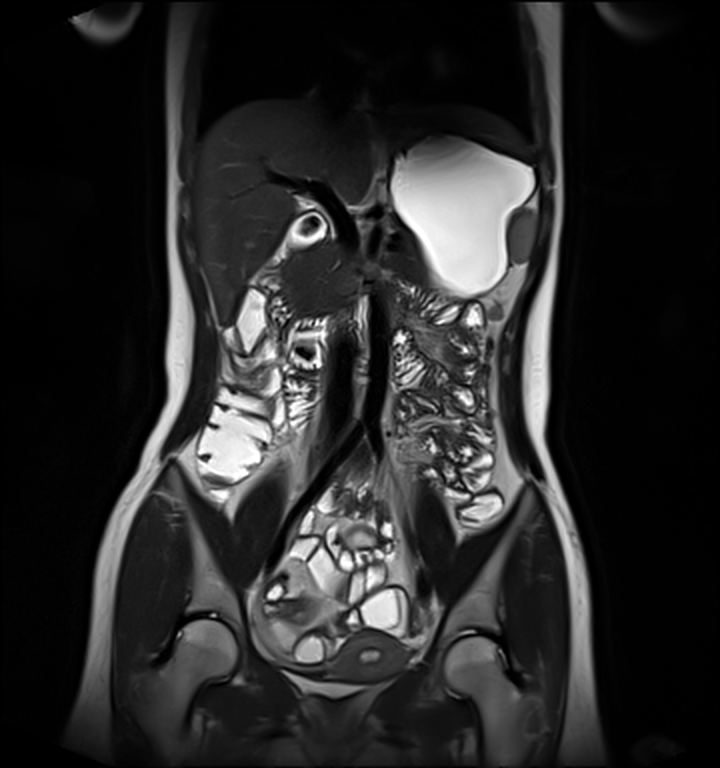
Bowel MRI (enterography), T2-weighted, coronal plane.
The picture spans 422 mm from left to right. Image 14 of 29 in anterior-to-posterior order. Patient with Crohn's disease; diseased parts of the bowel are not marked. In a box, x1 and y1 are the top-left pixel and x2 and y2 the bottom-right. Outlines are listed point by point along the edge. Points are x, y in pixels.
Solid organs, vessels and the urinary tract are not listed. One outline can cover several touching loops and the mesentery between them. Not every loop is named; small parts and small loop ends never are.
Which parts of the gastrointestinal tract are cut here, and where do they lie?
The stomach lies at box x1=388 y1=134 x2=539 y2=301.
Duodenum, 2 separate parts: outline 308,208 325,214 329,231 315,247 300,249 283,264 279,270 281,289 296,316 332,310 349,310 355,316 355,331 348,325 329,334 325,365 317,373 302,373 280,355 278,338 266,313 268,302 254,287 268,254 284,237 286,224; outline 384,270 397,274 397,277 403,280 404,284 415,282 425,290 426,294 431,294 431,299 424,303 421,309 418,309 415,305 410,307 406,305 405,301 400,301 399,303 392,301 390,292 398,284 392,283 388,285 384,283 382,279.
Small bowel, 5 separate parts: box x1=262 y1=572 x2=287 y2=613; outline 350,608 361,618 361,631 352,635 339,657 327,665 296,665 270,629 272,620 281,620 297,632 298,638 318,626 323,626 328,634 335,634 342,631 336,625 336,616; outline 282,362 289,362 295,370 291,375 298,380 309,382 310,376 318,374 323,380 323,399 309,406 309,427 299,435 289,427 281,435 276,433 286,423; outline 334,480 337,487 333,497 347,488 350,510 363,512 373,508 380,520 393,524 395,559 358,565 330,597 316,585 310,568 288,555 288,546 302,514 314,509 312,504, not counting the area inside outline 314,510 323,512 328,518 349,516 360,522 365,522 367,525 348,527 341,532 340,537 338,524 335,521 330,521 325,526 323,533 320,533 316,531 316,512; outline 436,296 449,298 450,302 479,300 485,306 485,325 467,331 479,344 479,371 487,386 495,436 485,445 495,456 495,463 487,468 491,483 461,501 446,499 444,486 424,479 416,466 432,461 432,456 424,451 424,438 434,426 439,428 440,438 463,444 468,420 424,415 410,421 403,435 394,433 394,396 404,392 390,387 394,352 388,342 398,326 411,332 426,358 441,362 451,377 456,377 454,366 460,358 448,351 446,335 452,326 458,325 456,320 436,327 428,321 429,317 420,315 424,304, not counting the area inside outline 432,382 438,388 441,388 445,393 439,397 432,397 431,395 426,395 425,393 418,393 418,390 422,386 431,384.
Ascending colon: outline 220,342 225,344 231,367 243,387 263,398 271,408 271,443 263,461 247,479 235,485 204,481 194,469 196,438 206,423 208,408 218,397.
The transverse colon lies at outline 244,288 250,296 254,290 261,294 277,338 273,353 281,364 285,416 281,427 272,427 270,423 272,402 248,391 238,379 224,343 222,326 234,317.
Sigmoid colon, 2 separate parts: box x1=344 y1=560 x2=409 y2=639; outline 488,486 497,486 503,492 503,511 483,525 460,523 454,513 456,506.